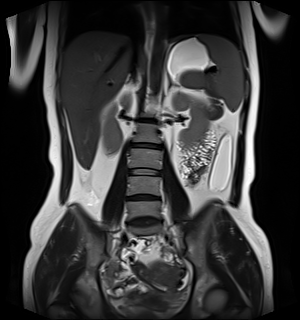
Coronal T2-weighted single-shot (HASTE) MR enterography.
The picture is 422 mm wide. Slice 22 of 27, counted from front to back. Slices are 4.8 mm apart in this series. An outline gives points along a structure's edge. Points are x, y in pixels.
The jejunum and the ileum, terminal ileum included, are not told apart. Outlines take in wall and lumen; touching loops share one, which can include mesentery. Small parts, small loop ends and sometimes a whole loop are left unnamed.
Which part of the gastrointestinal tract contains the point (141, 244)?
Small intestine.
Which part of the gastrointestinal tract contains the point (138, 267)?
Sigmoid colon.
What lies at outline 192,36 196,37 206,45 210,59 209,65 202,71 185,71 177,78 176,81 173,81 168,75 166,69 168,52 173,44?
Stomach.
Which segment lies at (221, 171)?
Descending colon.
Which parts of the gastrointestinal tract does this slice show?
The slice passes through the stomach to the left of the midline, the small intestine on both sides of the midline, the descending colon to the left of the midline and the sigmoid colon.